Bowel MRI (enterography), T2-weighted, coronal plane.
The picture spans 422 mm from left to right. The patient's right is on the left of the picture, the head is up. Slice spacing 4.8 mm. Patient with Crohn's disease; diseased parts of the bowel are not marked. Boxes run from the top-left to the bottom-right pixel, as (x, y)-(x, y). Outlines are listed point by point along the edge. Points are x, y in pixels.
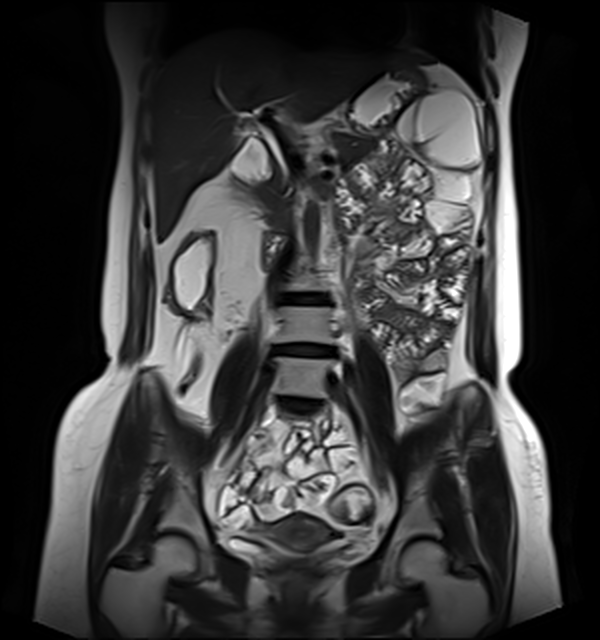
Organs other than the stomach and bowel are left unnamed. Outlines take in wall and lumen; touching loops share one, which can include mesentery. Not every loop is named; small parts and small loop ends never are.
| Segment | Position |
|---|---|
| stomach | box (344, 66)-(427, 133) |
| duodenum | box (226, 134)-(273, 213); box (258, 230)-(287, 273); outline (340, 176) (351, 178) (353, 187) (367, 204) (363, 215) (351, 231) (342, 231) (338, 227) (330, 201) (334, 184) |
| small intestine (jejunum and ileum) | box (172, 324)-(193, 373); outline (324, 418) (339, 426) (347, 441) (357, 450) (355, 465) (339, 476) (339, 483) (327, 501) (309, 511) (294, 511) (275, 523) (258, 523) (251, 529) (224, 525) (216, 513) (216, 498) (242, 455) (246, 438) (262, 422) (267, 422) (267, 443) (261, 453) (253, 456) (253, 463) (258, 468) (269, 468) (274, 484) (289, 486) (292, 480) (282, 473) (286, 459) (282, 444) (290, 428) (300, 422) (311, 422) (313, 435) (319, 438) (318, 424); outline (380, 138) (399, 140) (416, 160) (427, 166) (431, 189) (423, 202) (423, 217) (434, 234) (441, 236) (453, 232) (468, 210) (473, 216) (465, 303) (451, 347) (447, 351) (439, 347) (432, 349) (413, 373) (400, 373) (390, 365) (368, 331) (368, 316) (354, 303) (350, 291) (350, 274) (360, 256) (367, 256) (378, 274) (398, 259) (393, 249) (382, 249) (374, 243) (363, 223) (358, 225) (368, 204) (348, 175) (356, 162) (365, 160) (374, 151) |
| appendix | outline (196, 356) (203, 358) (203, 367) (199, 372) (199, 377) (183, 395) (176, 395) (176, 388) (182, 379) (182, 374) (188, 373) |
| cecum | outline (166, 280) (173, 280) (196, 298) (209, 298) (213, 302) (211, 315) (207, 319) (191, 321) (182, 321) (174, 315) (160, 301) (162, 284) |
| ascending colon | box (168, 230)-(219, 297) |
| transverse colon | outline (444, 90) (463, 92) (473, 104) (475, 119) (446, 127) (435, 136) (433, 147) (446, 164) (469, 170) (473, 195) (469, 209) (457, 227) (438, 235) (424, 217) (424, 202) (432, 189) (428, 166) (407, 141) (396, 135) (396, 124) (404, 112) (413, 110) (424, 96) |
| descending colon | outline (436, 348) (447, 354) (449, 360) (447, 373) (440, 371) (435, 375) (412, 377) (410, 374) (413, 374) (426, 359) (426, 356); outline (468, 120) (475, 120) (481, 130) (481, 161) (473, 171) (446, 163) (434, 147) (434, 140) (440, 132) |
| sigmoid colon | box (326, 482)-(375, 525); box (398, 372)-(447, 417) |